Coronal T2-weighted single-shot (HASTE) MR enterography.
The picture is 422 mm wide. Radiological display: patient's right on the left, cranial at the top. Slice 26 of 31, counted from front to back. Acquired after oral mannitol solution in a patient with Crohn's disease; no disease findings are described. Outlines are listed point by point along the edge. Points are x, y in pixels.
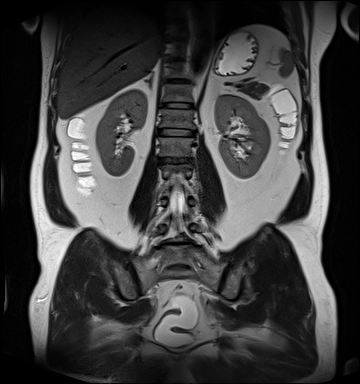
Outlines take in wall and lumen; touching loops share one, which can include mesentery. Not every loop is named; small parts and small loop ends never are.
The slice passes through the stomach on the left side, the ascending colon on the right side, the descending colon on the left side, the sigmoid colon and the rectum.
Stomach: outline (235, 30) (245, 30) (257, 40) (258, 53) (255, 64) (248, 72) (239, 76) (220, 76) (213, 71) (213, 63) (224, 41).
The ascending colon lies at outline (78, 114) (82, 114) (87, 122) (84, 130) (87, 136) (87, 143) (90, 147) (92, 171) (97, 181) (94, 192) (88, 197) (81, 196) (74, 190) (73, 184) (77, 181) (78, 176) (70, 168) (72, 165) (72, 159) (69, 155) (71, 140) (67, 134) (66, 126) (70, 118).
The descending colon occupies outline (274, 83) (282, 83) (288, 88) (297, 101) (299, 111) (299, 132) (287, 153) (283, 156) (277, 153) (277, 142) (279, 139) (277, 130) (280, 124) (266, 98) (270, 86).
Sigmoid colon: outline (176, 292) (188, 295) (197, 305) (197, 309) (181, 306) (176, 309) (166, 310) (167, 304).
Rectum: outline (181, 307) (195, 309) (198, 312) (198, 323) (187, 331) (193, 334) (195, 339) (189, 345) (184, 345) (180, 348) (169, 348) (154, 340) (153, 329) (168, 310) (179, 312).